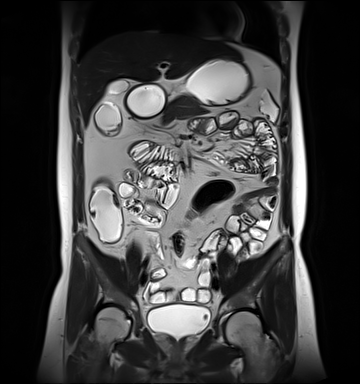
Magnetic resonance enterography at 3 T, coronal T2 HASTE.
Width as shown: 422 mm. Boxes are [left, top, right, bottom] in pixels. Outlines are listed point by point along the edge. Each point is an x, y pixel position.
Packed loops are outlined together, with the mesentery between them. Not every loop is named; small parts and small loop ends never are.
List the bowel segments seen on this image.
This slice shows the stomach on both sides of the midline, the duodenum, the small intestine (jejunum and ileum) on both sides of the midline, the cecum on the patient's right, the ascending colon on the patient's right, the transverse colon on the patient's right, the descending colon on the patient's left and the sigmoid colon.
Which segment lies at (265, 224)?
Small intestine (jejunum and ileum).
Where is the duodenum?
Box [187, 118, 201, 131].
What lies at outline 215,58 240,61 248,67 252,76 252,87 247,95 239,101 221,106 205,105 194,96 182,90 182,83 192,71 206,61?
Stomach.
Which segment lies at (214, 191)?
Sigmoid colon.